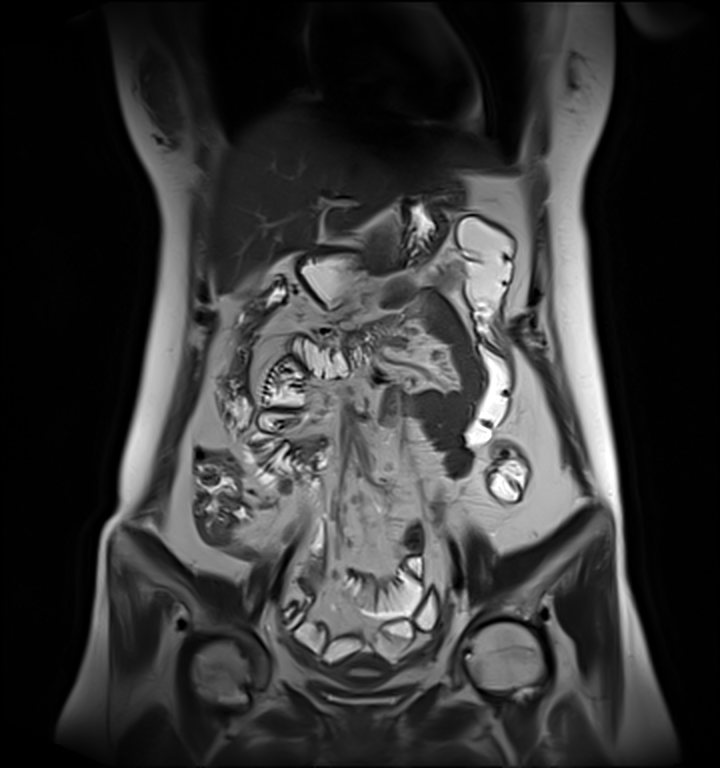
MR enterography, coronal T2-weighted HASTE.
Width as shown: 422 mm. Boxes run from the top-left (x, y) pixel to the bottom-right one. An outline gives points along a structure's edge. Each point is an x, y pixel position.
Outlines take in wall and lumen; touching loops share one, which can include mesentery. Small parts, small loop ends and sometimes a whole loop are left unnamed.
Seen on this image: the stomach on both sides of the midline, the small bowel on both sides of the midline, the appendix on the patient's right, the cecum on the patient's right, the ascending colon on the patient's right, the transverse colon on both sides of the midline, the descending colon on the patient's left and the sigmoid colon on the patient's left.
Stomach, 2 separate parts: box (294, 246) to (355, 311); box (400, 172) to (467, 257).
The small bowel lies in 3 separate regions: outline 424,288 439,290 453,304 469,337 477,342 481,367 487,372 481,405 463,430 463,441 475,454 469,475 450,479 444,471 444,454 432,447 420,422 400,409 402,392 426,388 447,392 458,387 450,348 430,335 419,319 410,317 401,328 407,338 403,347 384,343 365,365 345,379 310,379 305,384 305,419 286,427 281,437 297,442 321,434 329,440 331,457 327,467 319,472 321,489 314,493 296,483 289,493 278,493 258,483 254,468 242,457 242,444 228,433 220,415 218,394 222,378 227,374 227,389 239,394 246,387 247,376 249,387 255,392 268,366 286,351 288,336 296,332 311,334 326,326 351,330 382,316 399,314 402,306 422,295; outline 240,492 251,506 253,515 249,521 232,529 232,518 226,506 228,500 239,498; outline 320,522 325,526 325,575 317,584 315,601 307,617 325,622 332,636 359,632 368,640 376,633 380,622 362,615 348,597 344,591 346,572 355,568 376,578 393,576 400,560 408,553 402,543 406,528 414,522 421,522 425,532 425,593 411,616 411,623 417,630 415,639 399,661 388,663 375,653 356,653 328,665 296,643 280,627 282,606 302,595 298,576 312,559 310,546.
Appendix: box (218, 542) to (259, 561).
The cecum occupies outline 202,492 227,500 225,509 231,518 233,541 217,549 202,541 194,523 192,504.
Ascending colon: box (192, 446) to (243, 499).
The transverse colon lies in 2 separate regions: outline 278,280 287,286 287,299 285,303 272,307 265,321 253,328 253,343 247,350 249,371 243,378 245,387 236,393 226,385 228,372 234,365 234,326 244,306; outline 464,214 491,216 503,222 517,242 513,279 499,318 515,366 511,409 505,421 495,428 493,443 476,447 475,453 464,441 464,430 482,405 488,372 482,367 478,334 462,297 466,274 464,258 454,241 454,226.
The descending colon occupies box (484, 438) to (531, 503).
The sigmoid colon is seen at outline 430,584 435,584 439,590 441,615 433,631 422,633 414,627 412,616 420,607.